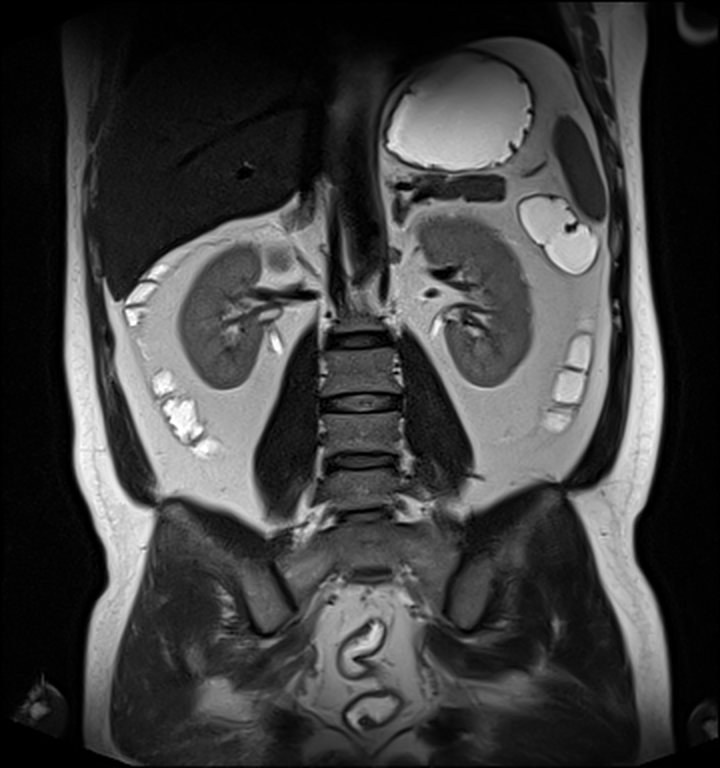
MR enterography, coronal T2-weighted HASTE.
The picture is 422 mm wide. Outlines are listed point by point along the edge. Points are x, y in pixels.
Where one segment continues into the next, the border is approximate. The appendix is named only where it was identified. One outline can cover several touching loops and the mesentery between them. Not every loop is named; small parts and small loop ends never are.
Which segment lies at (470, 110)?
Stomach.
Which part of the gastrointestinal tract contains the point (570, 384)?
Descending colon.
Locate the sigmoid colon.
Outline 372,616 381,618 387,626 385,643 375,653 364,645 357,633 352,633.
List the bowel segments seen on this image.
The slice passes through the stomach, the ascending colon to the right of the midline, the descending colon to the left of the midline, the sigmoid colon and the rectum.